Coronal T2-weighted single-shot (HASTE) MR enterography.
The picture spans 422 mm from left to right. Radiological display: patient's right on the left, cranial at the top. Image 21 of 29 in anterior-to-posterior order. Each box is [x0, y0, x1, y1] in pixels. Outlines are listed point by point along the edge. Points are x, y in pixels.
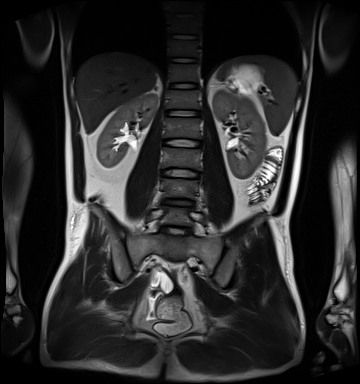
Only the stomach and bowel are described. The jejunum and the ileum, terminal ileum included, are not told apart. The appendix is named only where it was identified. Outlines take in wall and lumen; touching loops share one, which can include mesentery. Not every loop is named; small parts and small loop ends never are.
This slice shows the stomach on the left side, the jejunum/ileum, the descending colon on the left side, the sigmoid colon and the rectum.
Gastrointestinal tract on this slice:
- Stomach: box [226, 63, 264, 95]
- Jejunum/ileum: outline 156,269 163,269 168,274 173,283 173,287 168,293 162,295 151,307 148,302 148,294 151,289 152,273; outline 269,165 275,169 274,176 271,181 258,187 258,200 254,206 251,207 248,204 250,199 246,193 246,188 259,172 260,167 269,167
- Descending colon: outline 278,144 280,144 283,148 283,157 276,184 265,201 256,204 260,196 260,188 271,182 276,173 274,166 261,165 261,162 266,150
- Sigmoid colon: outline 163,268 166,269 170,272 173,270 175,271 175,274 176,275 175,276 175,279 176,280 177,283 174,284 171,277 169,275 169,274
- Rectum: box [152, 292, 193, 337]